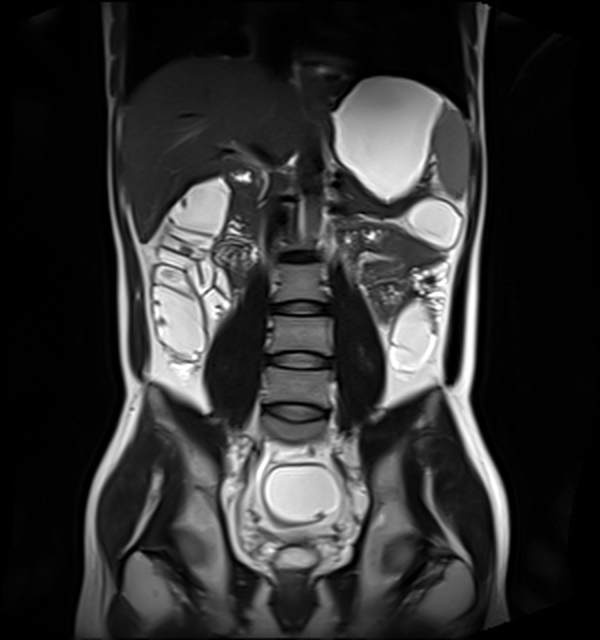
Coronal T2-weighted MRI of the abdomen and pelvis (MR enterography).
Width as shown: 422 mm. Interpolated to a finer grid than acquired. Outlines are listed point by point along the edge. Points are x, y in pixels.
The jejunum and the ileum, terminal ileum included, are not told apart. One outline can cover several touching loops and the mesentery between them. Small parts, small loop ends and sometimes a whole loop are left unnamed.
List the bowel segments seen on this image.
This slice shows the stomach to the left of the midline, the duodenum to the right of the midline, the small bowel on both sides of the midline, the ascending colon to the right of the midline, the descending colon to the left of the midline, the sigmoid colon and the rectum.
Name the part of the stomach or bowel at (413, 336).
Descending colon.
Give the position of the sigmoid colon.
Outline 308,444 315,446 313,455 290,457 285,461 321,462 331,468 341,486 343,503 339,511 317,523 294,525 285,517 264,509 260,478 264,464 270,461 276,450 283,452.
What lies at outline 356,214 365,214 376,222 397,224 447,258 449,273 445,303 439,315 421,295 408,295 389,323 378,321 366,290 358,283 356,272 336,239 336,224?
Small bowel.